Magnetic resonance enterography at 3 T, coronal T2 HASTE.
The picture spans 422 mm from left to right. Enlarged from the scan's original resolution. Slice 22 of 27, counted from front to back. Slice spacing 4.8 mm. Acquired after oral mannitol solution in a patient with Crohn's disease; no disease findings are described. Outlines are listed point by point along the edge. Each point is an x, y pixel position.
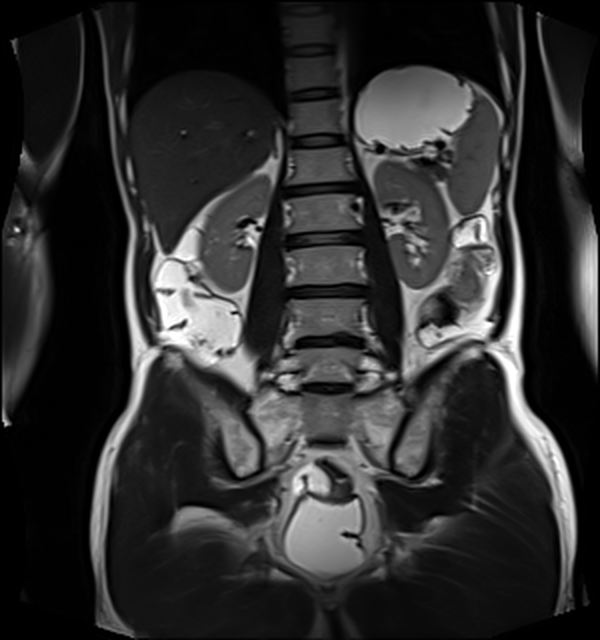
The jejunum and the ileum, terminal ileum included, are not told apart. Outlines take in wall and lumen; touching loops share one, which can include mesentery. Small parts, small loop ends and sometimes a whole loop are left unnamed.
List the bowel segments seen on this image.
This slice shows the stomach on the left side, the small intestine, the cecum on the right side, the ascending colon on the right side, the descending colon on the left side, the sigmoid colon and the rectum.
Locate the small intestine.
Outline (304, 464) (321, 464) (331, 474) (329, 497) (294, 493) (294, 472).
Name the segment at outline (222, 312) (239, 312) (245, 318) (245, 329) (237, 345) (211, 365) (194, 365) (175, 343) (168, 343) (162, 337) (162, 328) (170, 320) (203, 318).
Cecum.
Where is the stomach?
Outline (404, 64) (431, 64) (469, 82) (475, 90) (471, 117) (447, 143) (428, 145) (417, 153) (370, 149) (352, 131) (352, 106) (356, 94) (380, 70).
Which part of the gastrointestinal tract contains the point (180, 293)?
Ascending colon.